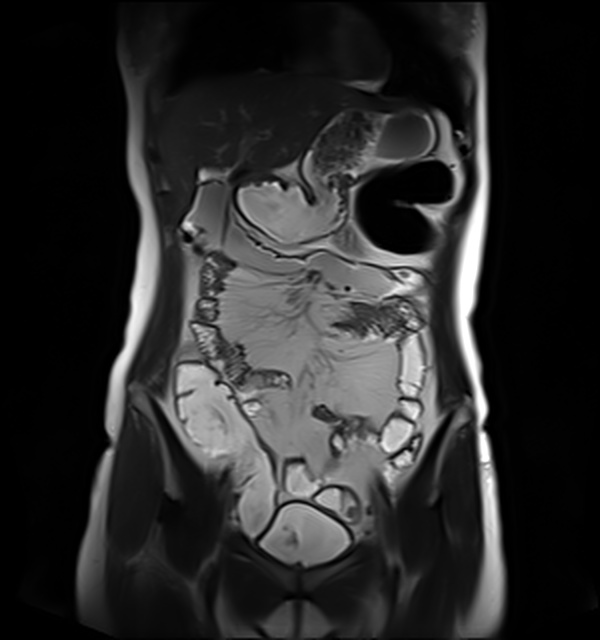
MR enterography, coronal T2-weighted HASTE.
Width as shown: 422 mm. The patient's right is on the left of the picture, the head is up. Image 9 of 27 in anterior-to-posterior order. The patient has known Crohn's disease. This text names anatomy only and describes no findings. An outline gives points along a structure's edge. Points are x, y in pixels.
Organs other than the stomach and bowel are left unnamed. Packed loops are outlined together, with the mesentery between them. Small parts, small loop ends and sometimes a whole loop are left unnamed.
Seen on this image: the stomach, the small intestine (jejunum and ileum) on both sides, the cecum on the right side, the ascending colon on the right side, the transverse colon on both sides, the descending colon on the left side and the sigmoid colon.
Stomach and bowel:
- Stomach: outline (400, 106) (429, 110) (439, 126) (439, 145) (429, 157) (380, 169) (352, 185) (347, 196) (347, 221) (339, 231) (311, 243) (286, 247) (274, 243) (240, 217) (232, 203) (236, 172) (243, 170) (250, 176) (271, 174) (299, 182) (298, 160) (316, 130) (334, 112) (342, 108) (391, 110)
- Small intestine (jejunum and ileum): outline (206, 254) (221, 254) (233, 266) (225, 278) (225, 289) (217, 296) (219, 315) (215, 325) (221, 335) (230, 344) (241, 344) (245, 348) (245, 359) (254, 370) (281, 370) (291, 376) (291, 387) (266, 387) (257, 394) (261, 409) (251, 421) (275, 456) (277, 499) (273, 511) (253, 529) (244, 529) (236, 517) (242, 456) (234, 450) (240, 441) (244, 418) (234, 399) (232, 384) (224, 375) (222, 362) (208, 361) (200, 353) (188, 325) (194, 315) (198, 272); outline (296, 456) (305, 458) (314, 472) (327, 478) (327, 485) (320, 487) (311, 499) (292, 497) (282, 487) (282, 464) (286, 458); outline (398, 296) (413, 296) (419, 300) (425, 318) (421, 339) (425, 346) (427, 371) (419, 392) (423, 413) (415, 422) (415, 433) (395, 453) (388, 455) (377, 445) (368, 445) (352, 437) (347, 440) (345, 451) (336, 459) (330, 455) (328, 445) (334, 428) (331, 423) (312, 417) (310, 412) (316, 404) (325, 404) (334, 414) (344, 418) (365, 416) (379, 430) (398, 407) (400, 397) (396, 387) (400, 365) (396, 344) (389, 339) (370, 341) (354, 337) (338, 324) (346, 315) (344, 310) (348, 302) (377, 304)
- Cecum: outline (224, 398) (235, 400) (243, 425) (235, 449) (225, 457) (212, 459) (184, 435) (182, 426) (198, 414) (207, 414)
- Ascending colon: outline (188, 346) (195, 348) (217, 368) (231, 388) (233, 397) (224, 397) (213, 409) (194, 415) (191, 421) (180, 427) (174, 411) (172, 374) (178, 352); outline (208, 180) (223, 182) (229, 217) (213, 251) (206, 249) (203, 255) (196, 255) (182, 237) (180, 220) (190, 207) (194, 190)
- Transverse colon: outline (230, 214) (254, 238) (282, 254) (295, 256) (325, 248) (344, 258) (384, 268) (411, 266) (423, 272) (425, 285) (409, 295) (385, 299) (336, 297) (315, 273) (298, 279) (291, 275) (266, 275) (240, 267) (219, 251) (214, 251); outline (426, 160) (441, 160) (455, 176) (455, 193) (447, 203) (419, 206) (437, 228) (433, 247) (419, 255) (396, 255) (376, 249) (354, 221) (356, 190) (380, 170)
- Descending colon: outline (416, 432) (423, 432) (423, 445) (413, 465) (392, 481) (384, 471) (382, 462) (401, 450)
- Sigmoid colon: outline (330, 484) (349, 486) (359, 496) (361, 517) (357, 523) (344, 523) (337, 515) (318, 507) (312, 501) (312, 496) (320, 488)